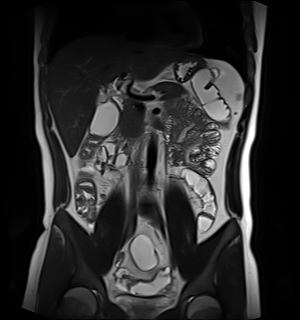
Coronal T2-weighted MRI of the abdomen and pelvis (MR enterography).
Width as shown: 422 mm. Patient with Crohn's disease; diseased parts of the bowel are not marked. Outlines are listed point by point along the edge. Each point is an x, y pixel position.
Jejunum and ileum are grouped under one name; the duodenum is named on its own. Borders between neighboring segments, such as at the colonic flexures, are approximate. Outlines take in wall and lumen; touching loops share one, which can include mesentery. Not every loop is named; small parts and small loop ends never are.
Seen on this image: the stomach on the left side, the duodenum on both sides, the small intestine (jejunum and ileum) on both sides, the cecum on the right side, the ascending colon on the right side, the transverse colon on both sides, the descending colon on the left side and the sigmoid colon.
Stomach: outline 190,56 202,59 206,65 199,69 186,81 180,82 175,78 173,66 179,60.
The duodenum appears in 3 parts: outline 115,93 120,94 124,99 124,108 122,110 120,110 118,106 111,98 111,96; outline 116,131 122,134 126,138 133,139 142,139 144,134 146,132 148,133 146,137 141,141 138,163 132,160 129,155 113,141 112,135; outline 165,102 171,103 169,114 171,117 172,129 170,133 170,139 167,143 165,143 163,140 162,131 162,121 166,113 164,104.
The small intestine (jejunum and ileum) appears in 3 parts: outline 108,141 113,142 119,149 122,149 129,157 129,163 118,169 120,177 116,181 108,180 97,170 90,166 95,161 96,148; outline 121,253 123,253 124,257 120,266 126,268 132,278 150,280 159,269 169,267 172,278 171,283 156,294 147,297 134,296 117,289 114,277 114,272 116,270 115,262; outline 182,98 191,100 204,112 209,119 218,125 221,148 215,158 216,167 208,178 186,165 171,165 167,167 165,162 166,145 171,139 173,129 171,109 174,101, not counting the area inside outline 186,128 188,128 185,131 185,132 183,132 183,131 and outline 188,150 189,151 188,152 188,154 187,155 187,159 187,158 186,157 186,155 187,154 187,151.
The cecum lies at outline 78,189 84,189 91,193 91,199 94,202 95,207 95,216 91,222 88,222 76,211 74,194.
Ascending colon, 2 separate parts: outline 80,172 88,174 95,185 96,198 94,201 92,199 92,193 90,191 84,188 78,188 75,190 75,183 78,179; outline 88,129 92,135 100,137 108,136 95,148 90,158 82,159 79,157 79,151 87,135.
Transverse colon, 2 separate parts: outline 105,101 113,102 115,106 119,109 119,122 112,134 106,136 92,134 88,128 91,115 94,112 96,105; outline 205,67 217,68 220,72 220,75 212,81 212,83 216,87 216,91 199,100 191,87 190,82 191,78 199,70.
The descending colon lies in 2 separate regions: outline 201,211 208,212 213,216 213,222 206,231 201,231 196,226 196,218; outline 217,88 231,111 228,126 224,128 221,127 217,122 207,116 200,103 201,100 203,100 209,95 215,93.
The sigmoid colon appears in 2 parts: outline 139,234 144,234 151,239 158,254 159,262 157,266 149,271 141,271 138,269 134,265 128,251 130,241; outline 171,166 186,166 209,180 215,194 217,206 214,215 208,211 202,210 200,199 182,178 173,177 169,173 168,168.